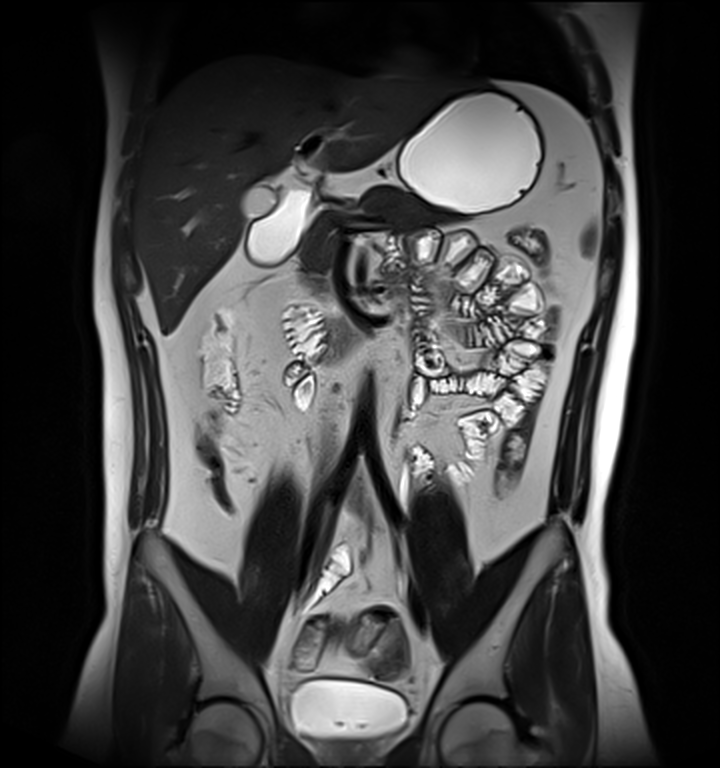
Bowel MRI (enterography), T2-weighted, coronal plane.
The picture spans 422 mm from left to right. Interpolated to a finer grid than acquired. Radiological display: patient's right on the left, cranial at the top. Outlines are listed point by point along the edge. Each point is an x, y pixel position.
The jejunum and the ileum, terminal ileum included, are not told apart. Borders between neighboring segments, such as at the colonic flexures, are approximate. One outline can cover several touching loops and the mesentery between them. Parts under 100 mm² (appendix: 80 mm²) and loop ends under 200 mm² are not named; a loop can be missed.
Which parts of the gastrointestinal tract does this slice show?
This slice shows the stomach to the left of the midline, the duodenum on both sides of the midline, the small intestine on both sides of the midline, the appendix to the right of the midline, the cecum to the right of the midline, the ascending colon to the right of the midline, the transverse colon to the right of the midline, the descending colon to the left of the midline and the sigmoid colon.
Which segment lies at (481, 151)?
Stomach.
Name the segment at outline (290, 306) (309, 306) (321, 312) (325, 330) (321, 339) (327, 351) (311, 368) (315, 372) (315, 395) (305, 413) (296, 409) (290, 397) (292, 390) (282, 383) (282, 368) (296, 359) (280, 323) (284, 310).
Small intestine.
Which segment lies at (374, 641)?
Sigmoid colon.
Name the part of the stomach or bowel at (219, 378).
Ascending colon.
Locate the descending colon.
Outline (540, 388) (543, 395) (535, 410) (521, 481) (513, 495) (502, 501) (498, 499) (494, 486) (504, 434) (524, 419) (526, 408) (534, 403); outline (522, 224) (533, 224) (549, 236) (551, 273) (547, 277) (538, 273) (538, 268) (523, 251) (504, 239) (504, 232) (510, 226); outline (554, 304) (561, 308) (559, 331) (553, 340) (555, 357) (551, 363) (546, 363) (540, 357) (540, 350) (546, 343) (546, 334) (550, 327) (546, 321) (546, 312).